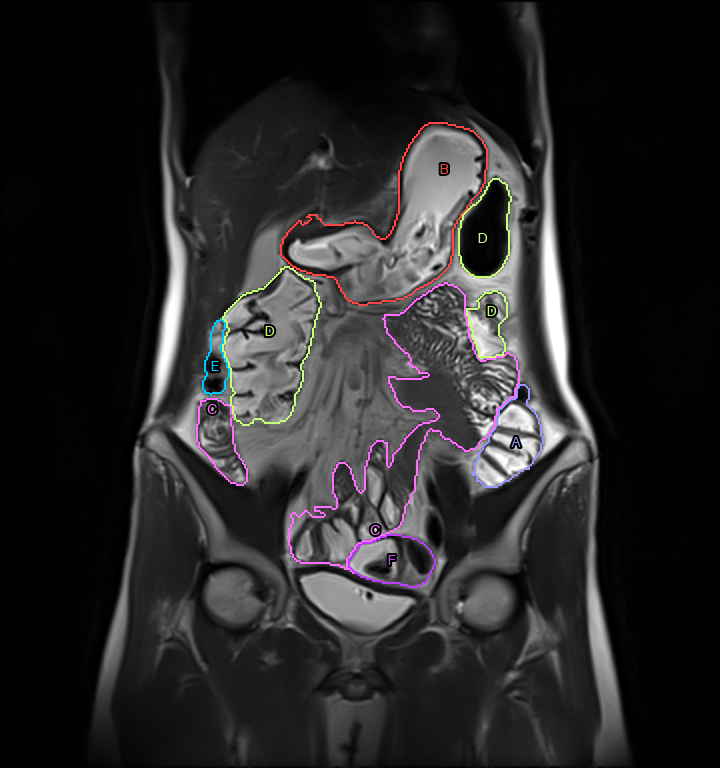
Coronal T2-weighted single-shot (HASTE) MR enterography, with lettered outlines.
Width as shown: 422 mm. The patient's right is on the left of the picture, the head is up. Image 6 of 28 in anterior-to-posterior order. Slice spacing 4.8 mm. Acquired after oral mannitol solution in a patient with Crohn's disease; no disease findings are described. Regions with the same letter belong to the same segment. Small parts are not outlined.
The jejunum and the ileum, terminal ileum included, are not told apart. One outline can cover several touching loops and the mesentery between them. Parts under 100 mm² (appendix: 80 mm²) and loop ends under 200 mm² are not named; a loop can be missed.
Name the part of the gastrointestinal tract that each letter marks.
A: descending colon
B: stomach
C: small bowel
D: transverse colon
E: ascending colon
F: sigmoid colon